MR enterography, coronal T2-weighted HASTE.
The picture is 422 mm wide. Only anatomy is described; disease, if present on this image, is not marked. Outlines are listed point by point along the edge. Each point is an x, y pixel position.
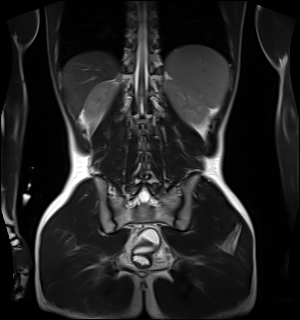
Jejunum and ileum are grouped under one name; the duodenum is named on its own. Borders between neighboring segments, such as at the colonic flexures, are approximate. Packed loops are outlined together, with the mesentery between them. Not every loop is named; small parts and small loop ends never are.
This slice shows the sigmoid colon and the rectum.
The sigmoid colon occupies outline (148, 227) (153, 228) (150, 230) (148, 238) (146, 240) (138, 242) (135, 241) (137, 234) (141, 230).
Rectum: outline (152, 229) (155, 229) (158, 232) (161, 239) (161, 244) (159, 248) (152, 254) (152, 264) (149, 267) (136, 267) (130, 258) (131, 250) (137, 243) (146, 241).